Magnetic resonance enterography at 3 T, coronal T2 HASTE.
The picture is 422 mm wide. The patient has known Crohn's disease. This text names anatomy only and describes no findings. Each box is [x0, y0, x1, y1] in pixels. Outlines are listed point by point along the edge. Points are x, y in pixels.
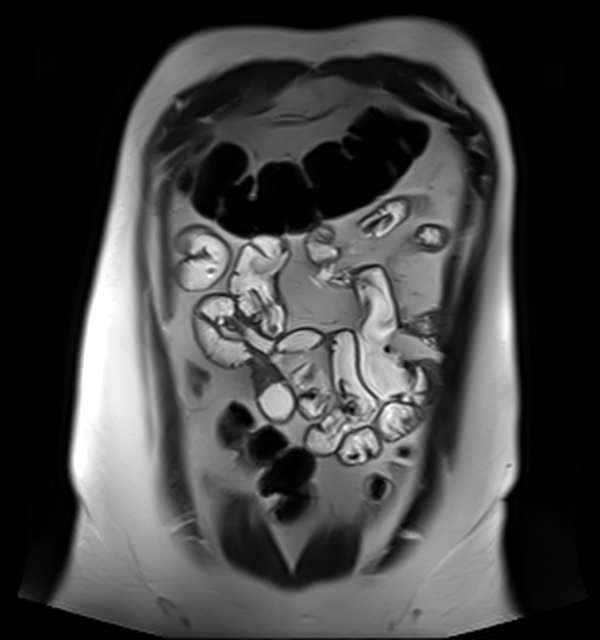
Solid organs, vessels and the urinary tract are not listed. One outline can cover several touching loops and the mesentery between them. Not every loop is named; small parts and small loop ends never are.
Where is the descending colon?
Box [366, 474, 395, 499]; box [388, 444, 413, 477].
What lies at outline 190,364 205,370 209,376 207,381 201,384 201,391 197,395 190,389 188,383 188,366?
Small bowel.
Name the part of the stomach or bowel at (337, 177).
Transverse colon.
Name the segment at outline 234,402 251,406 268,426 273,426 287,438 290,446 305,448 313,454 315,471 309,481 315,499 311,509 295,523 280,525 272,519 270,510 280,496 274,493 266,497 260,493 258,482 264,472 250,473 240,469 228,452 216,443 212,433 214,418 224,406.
Sigmoid colon.
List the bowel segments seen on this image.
Seen on this image: the small bowel on both sides, the transverse colon on both sides, the descending colon on the left side and the sigmoid colon.